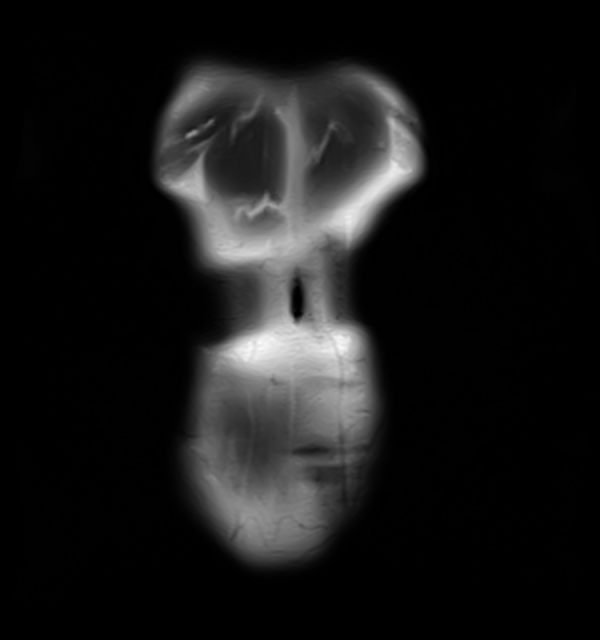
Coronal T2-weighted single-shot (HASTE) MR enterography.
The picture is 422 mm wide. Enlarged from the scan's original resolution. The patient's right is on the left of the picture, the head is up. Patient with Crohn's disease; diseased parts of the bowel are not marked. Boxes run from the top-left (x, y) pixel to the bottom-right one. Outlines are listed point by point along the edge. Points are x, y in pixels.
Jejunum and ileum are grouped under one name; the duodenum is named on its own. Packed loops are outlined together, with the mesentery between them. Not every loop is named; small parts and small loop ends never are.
This image shows no part of the stomach, small intestine, colon or rectum.